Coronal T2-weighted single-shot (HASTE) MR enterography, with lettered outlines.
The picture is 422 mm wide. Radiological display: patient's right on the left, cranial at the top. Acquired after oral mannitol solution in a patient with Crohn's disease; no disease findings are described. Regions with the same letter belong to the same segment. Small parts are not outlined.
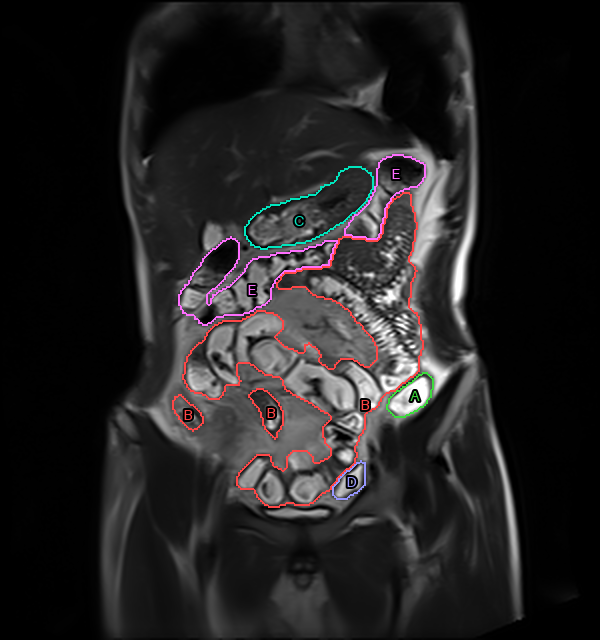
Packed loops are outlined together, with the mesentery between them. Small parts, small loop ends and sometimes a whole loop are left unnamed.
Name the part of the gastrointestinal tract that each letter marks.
A: descending colon
B: small intestine
C: stomach
D: sigmoid colon
E: transverse colon